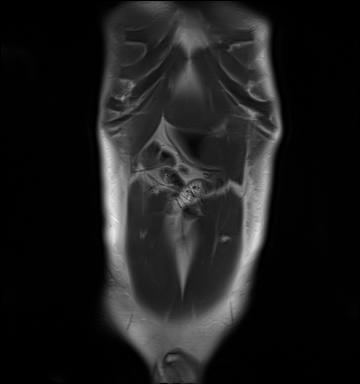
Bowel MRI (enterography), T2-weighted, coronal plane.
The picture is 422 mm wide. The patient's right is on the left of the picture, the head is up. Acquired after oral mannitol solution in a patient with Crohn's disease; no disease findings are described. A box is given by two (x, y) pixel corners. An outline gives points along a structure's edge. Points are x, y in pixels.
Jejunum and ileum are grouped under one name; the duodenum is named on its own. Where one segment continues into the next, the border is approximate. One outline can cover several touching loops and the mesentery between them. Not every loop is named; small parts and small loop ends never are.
The slice passes through the stomach, the small bowel and the transverse colon.
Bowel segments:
- Stomach: box (177, 131)-(232, 166)
- Small bowel: box (166, 177)-(210, 209)
- Transverse colon: box (143, 142)-(175, 168)